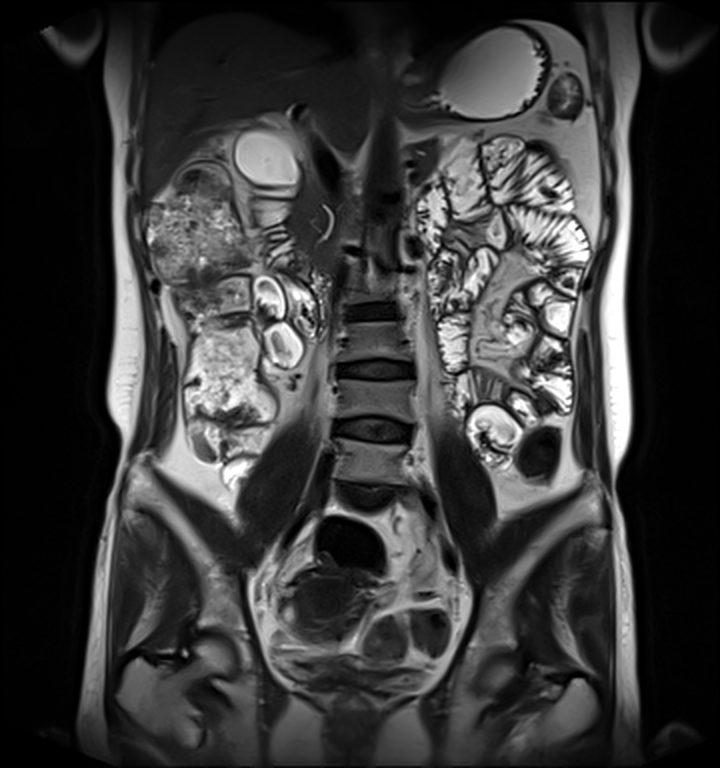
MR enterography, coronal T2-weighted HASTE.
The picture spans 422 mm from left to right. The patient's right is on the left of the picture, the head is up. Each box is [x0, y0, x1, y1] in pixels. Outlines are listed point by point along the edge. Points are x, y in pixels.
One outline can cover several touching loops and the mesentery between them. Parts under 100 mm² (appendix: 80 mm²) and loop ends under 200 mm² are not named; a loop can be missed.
Stomach and bowel:
- Stomach: box [418, 22, 551, 123]
- Duodenum: outline 260,124 291,134 303,166 303,183 289,227 297,249 333,280 325,304 325,337 318,335 316,302 310,290 283,271 266,269 262,257 264,238 250,223 248,202 256,190 236,171 232,146 240,132; outline 432,176 439,176 449,190 451,215 437,247 430,251 428,242 416,231 416,202
- Small intestine: box [220, 428, 263, 489]; box [254, 272, 315, 375]; outline 444,134 476,140 496,134 547,140 555,148 559,171 573,188 573,213 583,224 591,244 569,336 575,380 573,409 528,429 507,467 482,463 464,435 462,422 450,415 450,376 440,363 436,326 428,309 426,270 450,221 452,198 439,175 432,175 424,184 436,167 438,140, minus the area inside outline 506,252 517,252 533,272 533,277 509,292 499,316 505,343 519,350 509,373 521,385 512,385 499,373 470,361 474,308
- Cecum: outline 190,416 205,416 218,424 247,427 227,434 223,461 206,463 194,453 190,441 194,424 190,423
- Ascending colon: outline 202,160 213,160 227,172 233,201 239,208 243,239 235,251 243,262 243,271 251,274 251,325 261,346 259,369 279,398 277,413 265,425 218,423 205,415 190,415 188,421 184,415 182,380 194,336 190,322 174,307 174,282 160,279 152,269 148,226 154,198 188,164
- Descending colon: outline 538,426 559,428 561,439 557,457 541,473 524,477 516,469 514,452 522,438; box [546, 72, 583, 121]
- Sigmoid colon: box [314, 516, 387, 575]; box [364, 608, 453, 661]